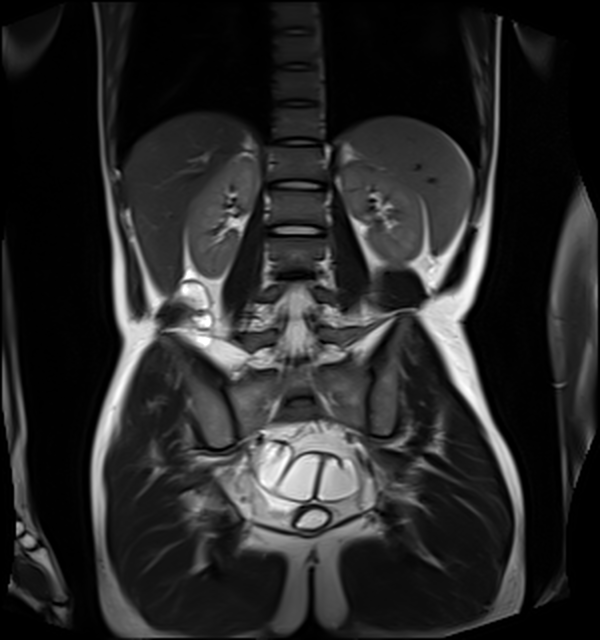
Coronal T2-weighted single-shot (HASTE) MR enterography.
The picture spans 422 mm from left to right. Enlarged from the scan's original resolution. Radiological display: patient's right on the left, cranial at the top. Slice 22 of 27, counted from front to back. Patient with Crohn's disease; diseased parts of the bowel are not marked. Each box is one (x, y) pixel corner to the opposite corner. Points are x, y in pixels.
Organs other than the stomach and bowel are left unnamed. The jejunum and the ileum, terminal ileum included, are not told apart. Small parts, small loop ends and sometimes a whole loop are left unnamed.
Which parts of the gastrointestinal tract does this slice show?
Seen on this image: the ascending colon on the patient's right, the sigmoid colon on both sides of the midline and the rectum.
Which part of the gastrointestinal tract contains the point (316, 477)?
Sigmoid colon.
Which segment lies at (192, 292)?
Ascending colon.
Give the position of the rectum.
Box (290, 504) to (333, 533).